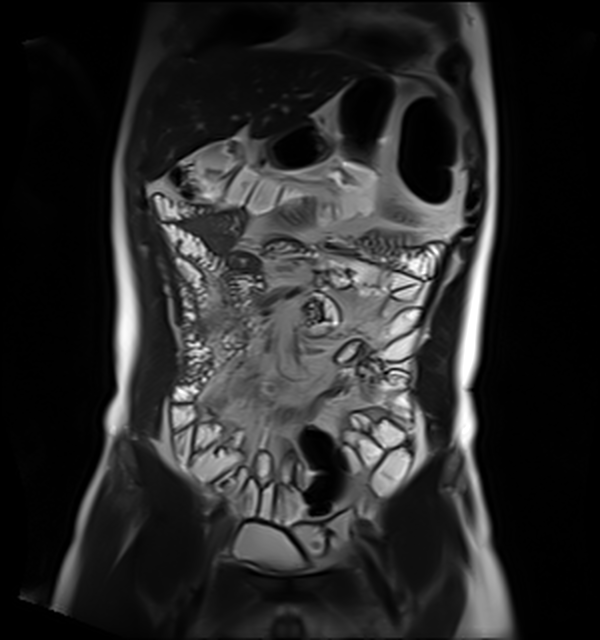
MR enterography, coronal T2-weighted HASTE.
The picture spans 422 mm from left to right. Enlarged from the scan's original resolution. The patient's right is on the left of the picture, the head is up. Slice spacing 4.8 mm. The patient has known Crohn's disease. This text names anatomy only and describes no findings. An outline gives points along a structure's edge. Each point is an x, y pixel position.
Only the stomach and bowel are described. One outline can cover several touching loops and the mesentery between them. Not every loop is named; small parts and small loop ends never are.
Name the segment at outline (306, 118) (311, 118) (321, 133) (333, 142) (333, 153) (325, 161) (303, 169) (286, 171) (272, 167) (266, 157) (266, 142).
Stomach.
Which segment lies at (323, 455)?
Sigmoid colon.
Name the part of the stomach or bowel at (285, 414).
Small intestine (jejunum and ileum).
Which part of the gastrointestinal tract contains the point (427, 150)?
Descending colon.
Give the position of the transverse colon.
Outline (216, 140) (239, 140) (247, 150) (250, 168) (266, 178) (299, 180) (305, 188) (305, 195) (284, 201) (275, 211) (263, 215) (252, 215) (223, 201) (211, 205) (182, 201) (168, 181) (170, 168) (187, 160) (196, 148); outline (368, 72) (387, 76) (395, 86) (387, 123) (373, 156) (373, 167) (379, 174) (375, 209) (371, 215) (358, 213) (351, 219) (332, 219) (322, 225) (320, 202) (336, 201) (328, 174) (344, 161) (344, 136) (338, 119) (340, 98).
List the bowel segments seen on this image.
This slice shows the stomach, the small intestine (jejunum and ileum) on both sides of the midline, the transverse colon on both sides of the midline, the descending colon on the patient's left and the sigmoid colon.